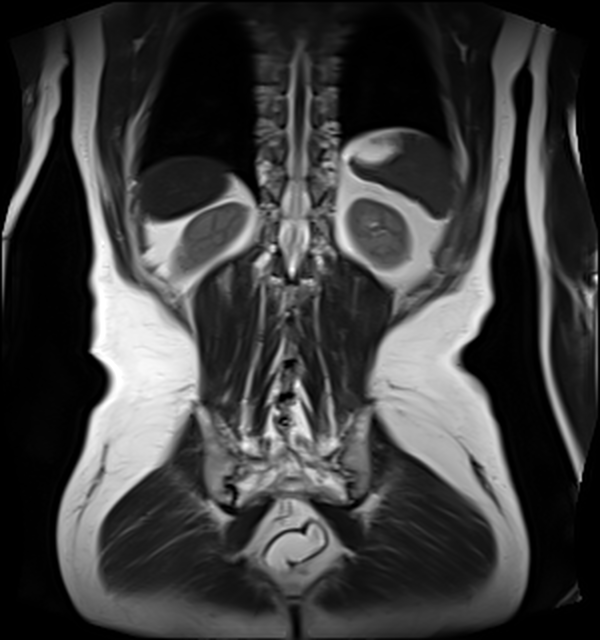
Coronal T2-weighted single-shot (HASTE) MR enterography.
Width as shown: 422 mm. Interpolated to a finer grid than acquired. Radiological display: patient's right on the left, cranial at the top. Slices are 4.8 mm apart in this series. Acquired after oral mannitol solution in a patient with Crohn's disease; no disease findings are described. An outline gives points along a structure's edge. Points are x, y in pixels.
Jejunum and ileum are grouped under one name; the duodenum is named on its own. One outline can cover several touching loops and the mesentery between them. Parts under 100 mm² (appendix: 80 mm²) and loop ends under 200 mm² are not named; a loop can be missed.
Seen on this image: the stomach on the left side and the rectum.
Stomach: outline 378,130 387,130 395,138 395,153 389,159 375,165 366,165 357,159 342,159 356,140 367,138.
The rectum occupies outline 310,518 317,520 327,532 327,547 287,573 274,573 268,569 262,559 268,540 286,528 299,528.